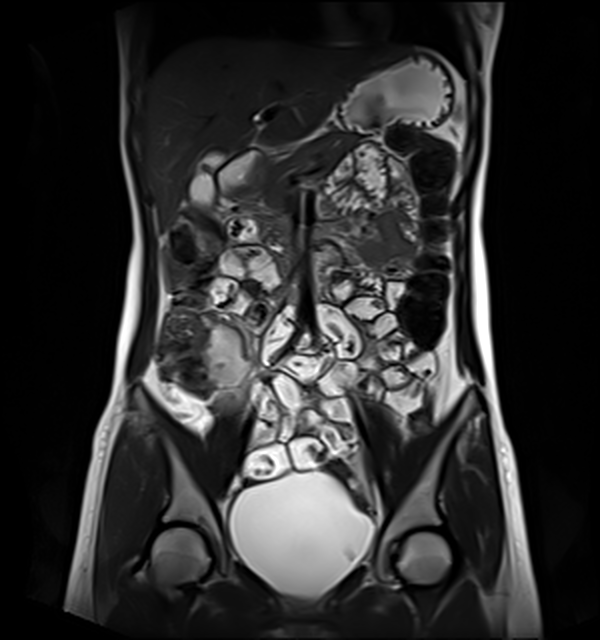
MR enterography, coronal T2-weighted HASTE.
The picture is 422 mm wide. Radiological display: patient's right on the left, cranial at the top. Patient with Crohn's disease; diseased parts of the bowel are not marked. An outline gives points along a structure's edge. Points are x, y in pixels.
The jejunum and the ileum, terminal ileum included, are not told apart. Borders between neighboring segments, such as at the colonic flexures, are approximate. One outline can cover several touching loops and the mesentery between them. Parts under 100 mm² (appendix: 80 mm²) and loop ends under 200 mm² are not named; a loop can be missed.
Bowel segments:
- Stomach: outline 260,170 261,189 255,195 235,205 220,195 218,190 227,192 232,188 243,186; outline 410,52 427,52 449,70 453,82 453,107 447,119 433,129 424,129 413,123 388,123 375,137 360,137 344,131 336,112 350,86 370,70
- Duodenum: outline 246,150 259,150 265,160 263,167 243,185 220,191 214,181 216,170 226,160
- Small bowel: outline 170,382 181,386 192,398 207,400 210,410 214,407 214,402 224,394 233,394 241,402 241,407 233,415 214,417 211,427 205,433 196,433 170,411 166,401 166,388; outline 358,142 379,144 388,154 399,158 413,178 419,196 421,243 413,260 411,277 405,282 405,293 397,300 395,317 399,322 397,329 411,338 420,352 435,352 439,373 425,384 425,403 403,417 359,389 349,392 353,402 353,421 359,434 359,449 349,456 353,460 351,463 341,455 334,455 319,467 307,471 280,473 271,479 244,477 242,464 248,453 256,415 250,401 250,382 254,376 267,376 268,370 260,367 256,356 252,355 250,332 239,319 230,317 229,323 245,336 245,349 253,360 253,367 239,387 219,393 214,391 212,378 200,357 200,350 210,339 210,330 200,321 202,318 198,314 216,308 194,288 198,280 213,278 212,274 216,273 216,262 228,245 226,230 222,227 228,218 251,216 258,224 263,220 263,233 273,236 275,243 283,248 281,255 273,254 279,285 269,297 277,308 288,291 288,282 299,262 295,335 311,332 317,336 320,333 320,302 310,265 310,250 316,242 333,240 350,264 361,264 364,261 362,254 348,236 357,236 368,218 366,210 360,209 341,221 322,223 314,209 314,196 338,160
- Cecum: outline 166,312 172,318 184,314 195,316 207,328 209,339 197,357 211,378 211,397 192,397 181,385 158,377 156,336
- Ascending colon: outline 190,206 203,208 221,224 225,230 225,249 213,267 203,277 197,278 193,288 205,300 203,309 197,315 184,313 172,317 168,313 168,294 162,283 162,248 168,241 166,230 170,220
- Transverse colon: outline 446,164 457,168 447,200 449,215 445,245 447,257 451,260 449,303 443,335 433,349 422,351 402,331 396,312 400,298 406,293 406,282 418,271 416,258 424,247 420,196 414,185 414,176
- Descending colon: outline 388,124 413,124 449,142 455,150 455,161 414,175 401,153 382,145 380,132
- Sigmoid colon: outline 334,456 341,456 351,466 355,474 353,479 340,477 328,469 326,460; outline 436,376 431,392 431,405 437,409 429,425 414,431 408,425 408,414 419,410 426,403 426,384